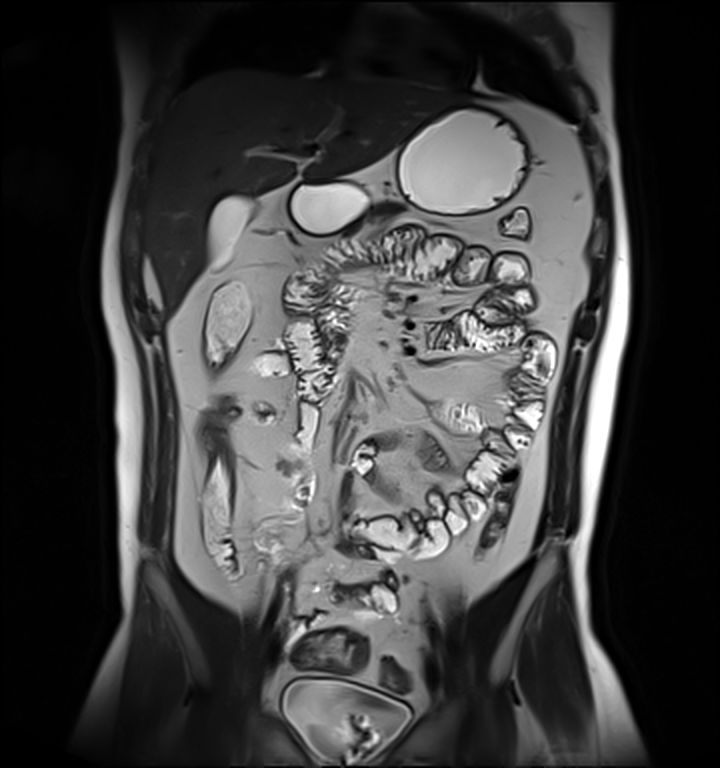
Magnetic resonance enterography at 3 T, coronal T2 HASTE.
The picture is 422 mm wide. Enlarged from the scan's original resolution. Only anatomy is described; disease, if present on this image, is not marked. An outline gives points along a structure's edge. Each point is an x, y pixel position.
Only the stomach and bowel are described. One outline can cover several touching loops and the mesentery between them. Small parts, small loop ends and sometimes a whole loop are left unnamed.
Stomach, 2 separate parts: outline 314,178 357,180 365,184 369,190 367,215 331,237 312,237 302,233 288,219 286,202 292,188; outline 458,104 479,104 503,112 527,138 531,167 521,191 507,205 479,215 448,217 428,213 402,197 396,181 396,158 424,122.
The small bowel lies in 7 separate regions: outline 230,440 237,462 233,519 235,563 243,568 239,579 230,579 216,565 204,545 202,488 208,479 210,452 220,442 227,444; outline 402,222 459,236 466,242 487,246 494,254 498,250 527,254 531,262 527,283 539,296 535,309 527,314 527,331 543,330 553,338 557,344 557,367 553,379 545,384 547,401 531,432 531,447 517,450 497,476 491,495 485,498 485,513 463,533 454,535 451,547 423,561 409,555 402,555 393,563 379,559 362,561 344,557 332,547 342,537 338,515 342,474 346,470 353,474 354,516 369,520 378,514 391,514 399,520 402,510 417,508 424,518 429,518 432,510 424,501 424,494 434,484 446,494 461,494 468,487 464,481 468,464 484,449 473,431 450,423 452,406 460,402 475,406 488,428 505,428 504,416 512,408 506,403 510,392 504,376 522,363 521,345 495,351 476,351 471,347 436,351 426,345 428,326 473,302 488,287 485,283 475,287 462,285 449,273 441,279 423,281 389,269 342,273 337,276 338,282 355,282 361,291 349,306 353,321 347,326 349,339 341,360 341,375 319,410 319,433 313,445 307,449 298,447 292,437 298,427 296,374 264,377 250,371 250,360 260,352 286,349 282,336 288,322 309,322 312,317 286,315 280,307 280,290 290,272 307,270 330,242 359,238; outline 308,470 315,476 315,491 303,508 303,521 295,527 259,528 270,538 281,540 281,557 272,565 263,553 258,555 252,549 252,524 256,520 283,520 280,496 286,492 293,496; outline 288,578 293,590 291,607 298,616 305,616 316,608 323,608 327,612 327,617 321,625 295,640 291,653 286,651 288,616 282,613 280,605 282,590; outline 386,568 397,576 397,613 388,615 382,611 379,619 352,619 350,612 355,607 338,607 332,603 332,584 377,584; outline 366,438 377,442 379,453 373,460 369,475 362,477 352,465 352,454; outline 426,432 445,450 449,462 447,469 424,469 418,452.
The cecum occupies outline 196,430 200,434 213,434 219,440 205,455 200,455 194,447.
The ascending colon lies in 2 separate regions: outline 212,394 235,394 235,403 241,408 233,427 227,430 227,441 196,429 196,414 204,406 214,403 210,399; outline 232,324 243,324 249,328 249,335 221,375 212,377 202,363 202,334 212,326.
The transverse colon lies in 2 separate regions: outline 230,278 245,280 249,286 255,314 251,327 243,323 212,325 202,333 210,292; outline 516,206 525,206 531,212 533,233 529,241 504,237 498,231 498,218.
Descending colon: outline 514,462 521,464 523,477 507,535 489,550 483,561 476,561 474,548 494,507 498,476.
The sigmoid colon appears in 2 parts: outline 334,626 349,626 371,638 367,667 357,675 294,671 288,654 296,640 312,630; outline 382,654 393,656 409,672 411,691 407,695 378,687 378,664.